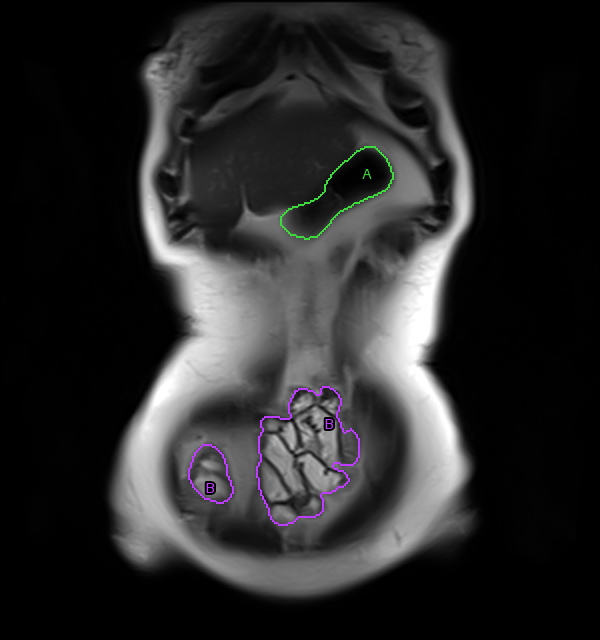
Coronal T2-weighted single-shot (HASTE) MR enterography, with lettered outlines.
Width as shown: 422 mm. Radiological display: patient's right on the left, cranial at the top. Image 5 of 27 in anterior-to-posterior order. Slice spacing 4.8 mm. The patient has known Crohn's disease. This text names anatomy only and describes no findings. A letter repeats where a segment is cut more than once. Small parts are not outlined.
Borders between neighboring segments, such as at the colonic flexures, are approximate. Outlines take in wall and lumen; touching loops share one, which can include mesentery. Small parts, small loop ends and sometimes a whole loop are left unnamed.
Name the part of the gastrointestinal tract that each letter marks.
A: stomach
B: jejunum/ileum